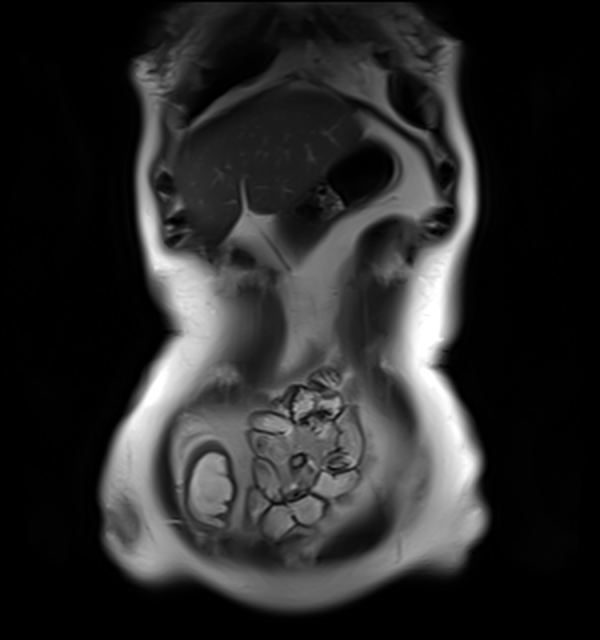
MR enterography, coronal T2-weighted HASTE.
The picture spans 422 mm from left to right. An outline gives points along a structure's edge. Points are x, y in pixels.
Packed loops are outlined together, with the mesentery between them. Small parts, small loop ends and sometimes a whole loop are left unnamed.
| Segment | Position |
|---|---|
| stomach | outline (232, 240) (247, 240) (255, 244) (267, 256) (265, 263) (255, 269) (232, 267) (224, 259) (224, 246); outline (364, 138) (383, 140) (403, 162) (399, 185) (359, 211) (338, 219) (301, 263) (290, 261) (274, 241) (268, 222) (293, 204) (302, 190) (322, 175) (328, 162) (340, 150) |
| small bowel | outline (204, 442) (217, 442) (229, 454) (235, 480) (235, 499) (227, 527) (209, 531) (196, 523) (186, 501) (188, 460); outline (340, 348) (349, 358) (349, 371) (341, 376) (337, 391) (341, 394) (346, 382) (354, 376) (357, 378) (359, 399) (351, 405) (357, 408) (365, 436) (365, 451) (359, 464) (361, 479) (349, 501) (334, 501) (329, 513) (315, 527) (297, 528) (305, 537) (274, 541) (257, 527) (248, 525) (244, 517) (246, 492) (254, 483) (254, 454) (246, 441) (248, 418) (256, 410) (265, 410) (268, 400) (281, 396) (290, 386) (307, 386) (312, 372) (331, 368) (332, 356), not counting the area inside outline (298, 426) (307, 428) (320, 442) (327, 442) (329, 447) (323, 452) (321, 463) (303, 451) (288, 455) (289, 479) (284, 481) (278, 469) (278, 462) (284, 457) (282, 442) |
| transverse colon | outline (308, 340) (313, 340) (318, 346) (329, 344) (331, 347) (303, 377) (296, 379) (291, 385) (262, 389) (260, 386) (265, 386) (272, 380) (285, 378) (308, 357); outline (388, 214) (403, 216) (409, 227) (381, 261) (362, 267) (356, 259) (356, 238) (368, 224) |